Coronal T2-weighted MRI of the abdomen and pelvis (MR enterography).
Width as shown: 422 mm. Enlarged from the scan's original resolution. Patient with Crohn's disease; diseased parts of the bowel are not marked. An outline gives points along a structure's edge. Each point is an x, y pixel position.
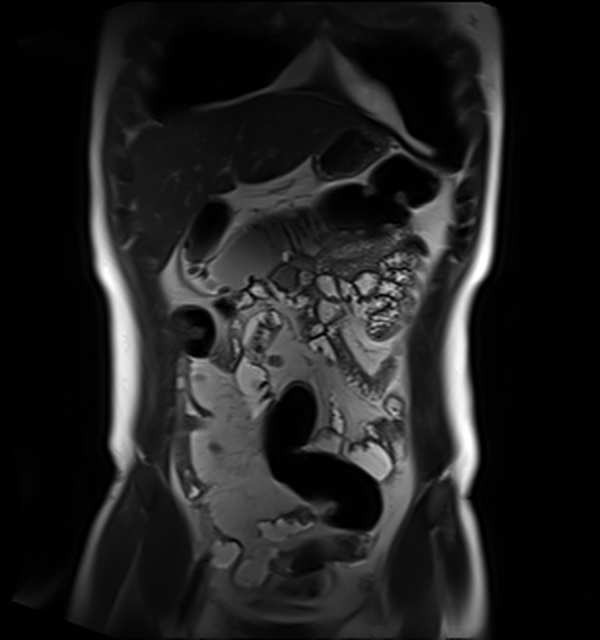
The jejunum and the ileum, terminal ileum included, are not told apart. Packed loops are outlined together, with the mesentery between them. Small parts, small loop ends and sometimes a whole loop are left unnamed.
This slice shows the stomach, the jejunum/ileum on both sides of the midline, the transverse colon on both sides of the midline and the sigmoid colon.
The stomach is seen at outline 368,120 377,120 391,130 389,149 359,175 318,181 312,171 312,156 336,132.
Jejunum/ileum, 3 separate parts: outline 406,228 427,246 427,255 421,258 421,267 417,270 417,285 411,292 415,303 409,319 385,341 372,341 366,335 366,322 349,311 341,322 345,343 368,374 375,374 384,358 395,358 395,373 387,391 401,396 405,402 405,457 397,462 391,477 378,481 341,455 314,449 314,434 328,425 330,402 341,410 345,418 345,435 350,440 362,437 364,422 381,418 386,412 381,403 372,405 356,395 346,385 337,365 330,365 321,353 308,349 302,337 302,322 297,309 283,301 272,301 271,307 283,316 283,325 265,352 269,383 277,399 263,415 250,415 250,408 229,373 218,369 207,357 191,358 191,373 201,376 201,379 191,380 191,393 213,414 205,427 189,434 191,463 197,477 207,484 207,491 201,498 205,509 198,511 182,493 176,475 176,438 180,435 182,406 174,378 176,358 182,353 184,338 172,323 172,312 182,304 197,304 205,308 215,322 215,343 227,342 228,320 212,307 214,300 241,292 254,280 269,278 296,254 315,256 322,242 332,234 348,238 379,238, excluding the area inside outline 256,304 259,304 261,307 259,309 256,309 255,311 252,311 251,313 246,313 250,308 253,308; outline 214,528 239,540 243,553 262,564 267,564 280,552 293,552 293,565 300,572 329,568 335,574 335,583 327,593 305,601 282,601 259,589 238,589 230,581 229,571 214,569 208,563 208,546 214,537; outline 298,506 311,510 315,516 315,523 311,527 277,541 256,535 254,526 258,520 277,518.
The transverse colon is seen at outline 398,152 441,178 439,195 431,203 416,209 405,225 377,237 332,233 321,240 321,247 315,255 296,253 267,277 254,279 245,289 217,297 204,297 190,291 174,271 172,262 176,244 204,202 221,200 233,210 233,223 227,226 221,239 207,254 205,259 209,260 226,245 236,228 272,214 291,214 300,208 311,208 326,188 344,182 365,182 376,164.
Sigmoid colon: outline 292,384 309,386 317,404 315,427 305,449 341,456 348,464 371,476 381,488 383,513 371,531 342,531 326,525 322,514 331,503 306,501 272,477 264,451 264,416.